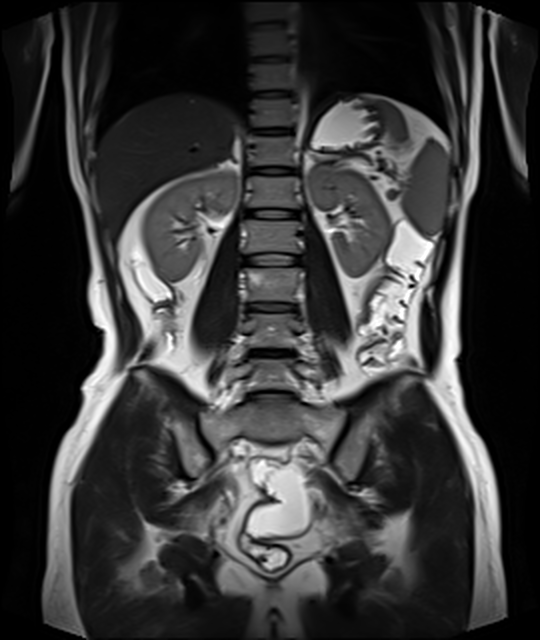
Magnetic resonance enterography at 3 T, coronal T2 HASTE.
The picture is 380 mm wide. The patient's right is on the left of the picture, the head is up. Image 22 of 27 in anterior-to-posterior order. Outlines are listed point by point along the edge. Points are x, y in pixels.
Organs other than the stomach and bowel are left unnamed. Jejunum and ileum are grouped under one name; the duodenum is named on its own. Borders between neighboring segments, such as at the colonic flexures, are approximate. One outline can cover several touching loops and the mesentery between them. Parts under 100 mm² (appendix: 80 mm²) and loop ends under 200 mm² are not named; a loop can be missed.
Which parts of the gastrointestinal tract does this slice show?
This slice shows the stomach on the patient's left, the appendix on the patient's right, the cecum on the patient's right, the ascending colon on the patient's right, the descending colon on the patient's left, the sigmoid colon and the rectum.
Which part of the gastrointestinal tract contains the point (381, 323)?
Descending colon.
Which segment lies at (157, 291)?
Ascending colon.
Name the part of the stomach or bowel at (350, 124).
Stomach.
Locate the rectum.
Outline (304, 486) (307, 486) (313, 502) (311, 529) (297, 539) (277, 542) (285, 544) (293, 555) (283, 569) (268, 573) (236, 547) (236, 536) (244, 514) (262, 496) (279, 496) (286, 490).